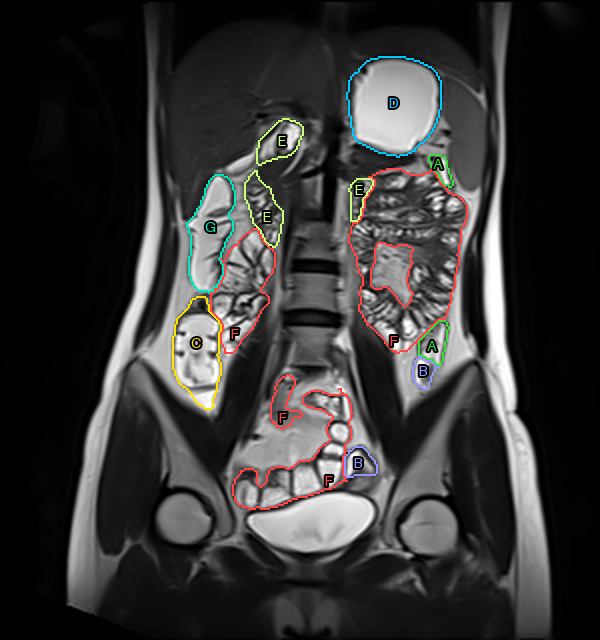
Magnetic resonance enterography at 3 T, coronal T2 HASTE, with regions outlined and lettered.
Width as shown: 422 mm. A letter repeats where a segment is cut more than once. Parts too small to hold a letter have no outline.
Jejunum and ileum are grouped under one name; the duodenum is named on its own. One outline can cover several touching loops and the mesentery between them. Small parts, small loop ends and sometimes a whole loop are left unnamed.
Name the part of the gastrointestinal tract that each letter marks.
A: descending colon
B: sigmoid colon
C: ascending colon
D: stomach
E: duodenum
F: small intestine (jejunum and ileum)
G: transverse colon